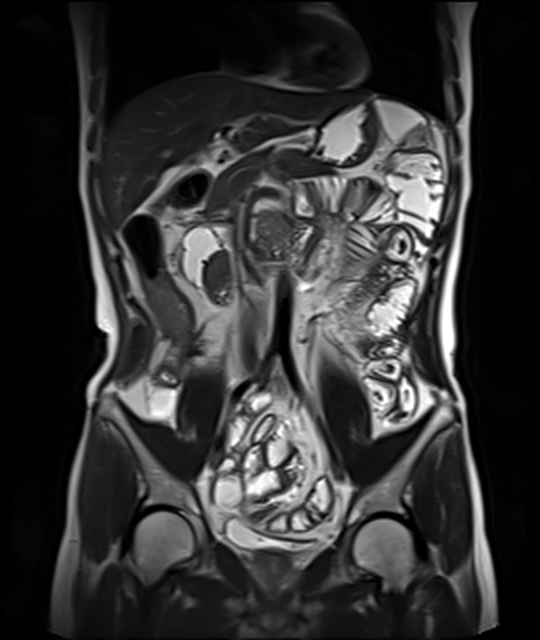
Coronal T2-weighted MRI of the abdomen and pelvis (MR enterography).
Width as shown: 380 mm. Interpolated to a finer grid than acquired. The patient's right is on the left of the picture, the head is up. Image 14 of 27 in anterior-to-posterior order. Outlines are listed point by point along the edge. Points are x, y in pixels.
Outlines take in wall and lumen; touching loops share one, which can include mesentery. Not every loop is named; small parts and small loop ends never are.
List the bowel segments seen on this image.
Seen on this image: the stomach on both sides of the midline, the duodenum to the right of the midline, the small intestine (jejunum and ileum) on both sides of the midline, the cecum to the right of the midline, the ascending colon to the right of the midline, the transverse colon on both sides of the midline, the descending colon to the left of the midline and the sigmoid colon.
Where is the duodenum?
Outline (198, 170) (207, 170) (211, 174) (209, 191) (203, 197) (200, 195) (200, 178) (194, 173).
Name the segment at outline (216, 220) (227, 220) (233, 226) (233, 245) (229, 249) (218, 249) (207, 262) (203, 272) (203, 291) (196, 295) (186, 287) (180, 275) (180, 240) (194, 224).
Transverse colon.
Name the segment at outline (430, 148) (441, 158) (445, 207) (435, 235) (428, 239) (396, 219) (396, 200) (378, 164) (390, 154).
Descending colon.
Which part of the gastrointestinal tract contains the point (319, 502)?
Sigmoid colon.